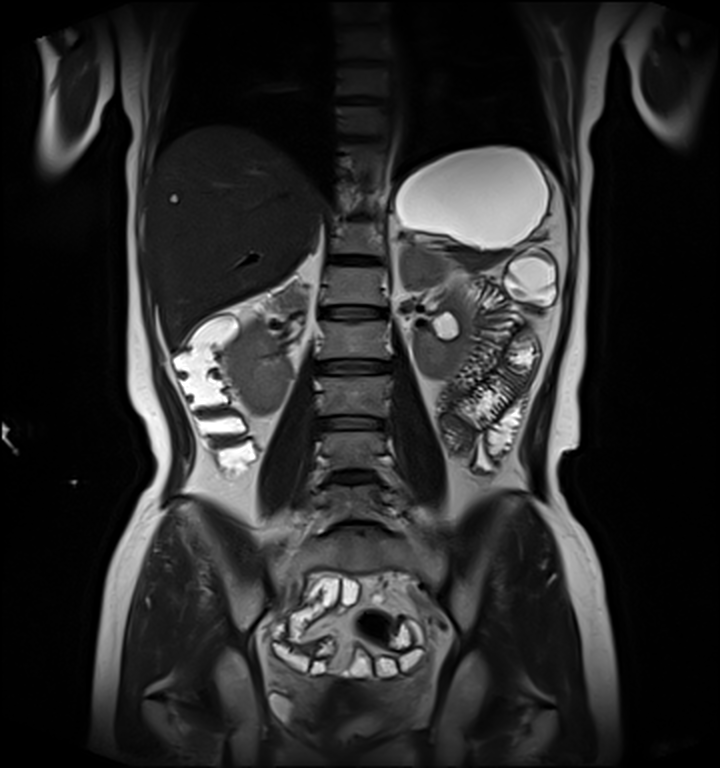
MR enterography, coronal T2-weighted HASTE.
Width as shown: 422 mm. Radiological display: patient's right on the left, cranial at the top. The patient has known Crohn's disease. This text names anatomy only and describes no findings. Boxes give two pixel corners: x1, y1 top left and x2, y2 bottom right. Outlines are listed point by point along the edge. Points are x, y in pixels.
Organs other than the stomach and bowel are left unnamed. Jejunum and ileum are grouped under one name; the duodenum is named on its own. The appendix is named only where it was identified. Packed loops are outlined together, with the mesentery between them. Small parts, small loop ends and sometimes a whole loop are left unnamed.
Gastrointestinal tract on this slice:
- Stomach: box x1=392 y1=142 x2=553 y2=249
- Small intestine (jejunum and ileum): outline 316,568 345,570 359,580 361,593 353,609 341,615 330,609 323,619 301,632 300,642 317,640 322,634 337,638 337,651 325,671 321,675 304,675 274,659 264,643 264,632 270,622 281,618 298,601 304,593 306,574; box x1=266 y1=692 x2=291 y2=725; outline 356,640 374,654 397,656 421,646 427,657 423,663 397,677 360,681 340,675 352,657; box x1=434 y1=274 x2=543 y2=463
- Ascending colon: outline 222,312 235,314 241,326 237,339 221,352 231,407 245,416 251,435 259,442 259,459 248,465 237,481 216,475 212,454 192,423 188,402 182,397 170,363 172,354 182,349 184,340 200,324
- Descending colon: outline 476,432 483,434 487,455 503,464 501,471 479,481 474,481 466,473 466,462 470,459; box x1=502 y1=246 x2=559 y2=315
- Sigmoid colon: box x1=354 y1=606 x2=427 y2=653
- Rectum: outline 376,710 391,714 397,720 397,727 374,735 363,747 343,755 334,755 331,749 322,747 322,740 340,722